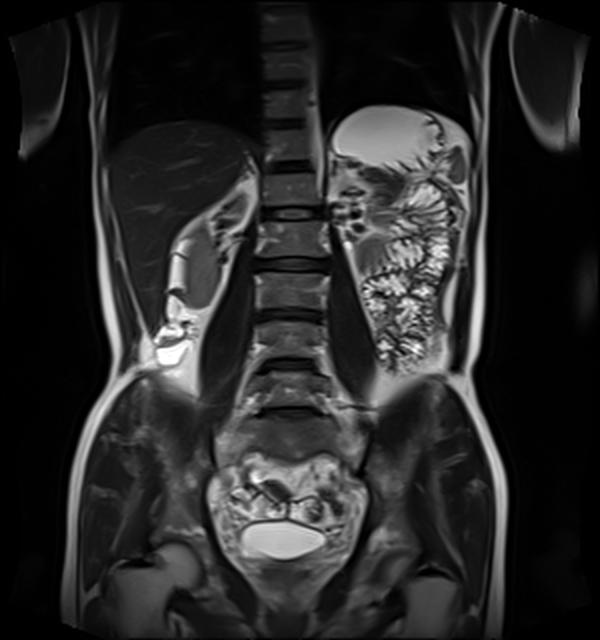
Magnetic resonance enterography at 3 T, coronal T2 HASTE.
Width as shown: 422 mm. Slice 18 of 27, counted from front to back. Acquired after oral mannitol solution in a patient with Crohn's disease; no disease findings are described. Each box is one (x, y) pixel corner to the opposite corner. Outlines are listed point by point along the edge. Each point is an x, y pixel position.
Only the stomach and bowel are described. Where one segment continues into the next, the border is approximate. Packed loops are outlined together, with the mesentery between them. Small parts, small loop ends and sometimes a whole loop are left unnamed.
{"stomach": "box (330, 104) to (445, 175)", "small intestine (jejunum and ileum)": "outline 250,470 259,472 263,480 261,489 276,502 289,504 290,500 315,496 321,509 319,515 311,520 313,525 300,525 291,521 248,521 232,511 228,503 230,490 234,484 241,484; box (360, 184) to (449, 373)", "ascending colon": "outline 180,238 187,238 189,243 185,250 185,289 179,295 195,310 197,319 189,334 191,347 179,362 179,375 170,379 156,361 150,336 164,321 168,264", "descending colon": "outline 434,180 443,180 455,192 455,197 463,208 463,215 457,222 459,241 453,260 453,275 445,289 442,289 442,276 450,261 448,224 452,216 444,199 444,192", "sigmoid colon": "outline 266,480 281,482 291,492 289,503 278,501 268,495 264,491"}